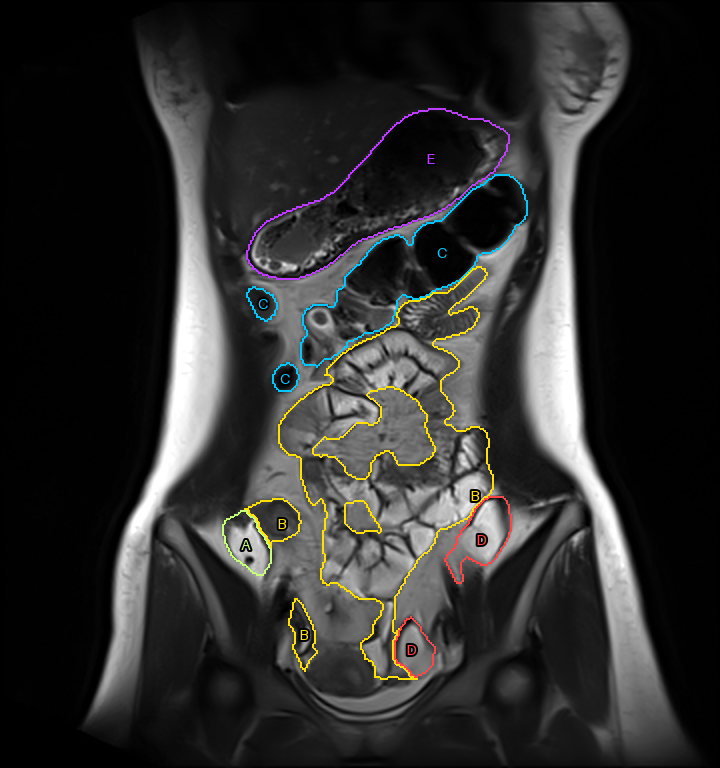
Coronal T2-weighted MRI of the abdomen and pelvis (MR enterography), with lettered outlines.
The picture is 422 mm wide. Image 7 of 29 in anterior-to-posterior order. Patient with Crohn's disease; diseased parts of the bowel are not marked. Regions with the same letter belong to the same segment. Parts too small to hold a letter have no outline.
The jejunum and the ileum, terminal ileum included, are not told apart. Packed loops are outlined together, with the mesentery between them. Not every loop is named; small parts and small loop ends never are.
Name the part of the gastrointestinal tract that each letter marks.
A: cecum
B: small intestine
C: transverse colon
D: sigmoid colon
E: stomach